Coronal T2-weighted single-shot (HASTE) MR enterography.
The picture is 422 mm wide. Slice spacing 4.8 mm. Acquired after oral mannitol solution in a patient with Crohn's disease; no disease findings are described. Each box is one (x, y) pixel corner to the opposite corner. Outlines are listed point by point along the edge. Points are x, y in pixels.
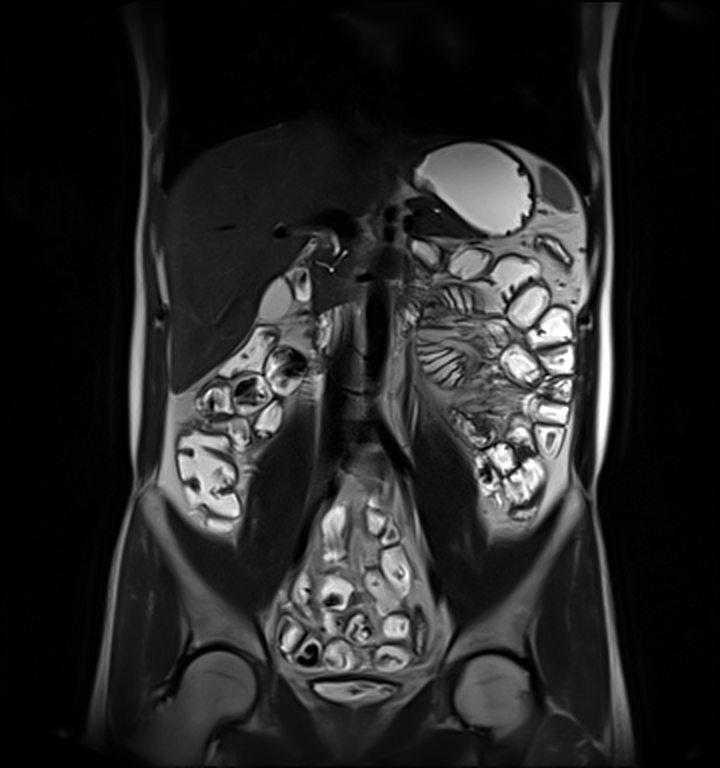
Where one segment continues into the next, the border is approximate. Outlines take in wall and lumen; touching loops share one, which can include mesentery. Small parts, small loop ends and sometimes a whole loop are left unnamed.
{"stomach": "box (408, 140) to (535, 239)", "duodenum": "outline 308,236 317,236 319,247 309,262 313,280 311,299 300,303 294,299 284,272 300,257; outline 342,302 353,304 353,311 343,318 331,353 320,357 306,337 304,318; outline 410,236 437,240 445,255 441,267 431,274 433,289 417,316 417,325 408,329 398,323 394,304 396,300 412,297 410,290 402,285 412,263 406,249", "small intestine (jejunum and ileum)": "outline 276,342 311,352 309,365 323,374 323,387 317,397 303,391 288,395 283,400 279,429 262,441 246,461 234,455 232,438 225,431 200,419 194,398 216,374 233,380 246,372 263,372 262,362; outline 370,498 397,526 399,541 413,568 405,607 411,624 411,651 417,657 391,675 373,669 334,673 323,667 300,667 278,649 278,610 288,599 292,580 302,568 318,575 322,567 320,520 334,504 343,504 349,514 347,559 337,573 362,589 362,570 378,561 380,551 380,542 364,529 362,512, excluding the area inside outline 366,598 371,602 371,607 379,618 379,633 381,634 381,641 376,641 376,634 374,633 372,620 370,619 370,616 362,609 362,604; outline 454,246 487,248 495,254 489,275 471,284 477,305 484,312 505,314 508,302 516,294 543,280 551,292 551,303 567,306 573,316 575,385 563,445 557,455 541,460 545,466 543,479 531,497 509,509 480,493 472,471 472,450 448,419 456,394 432,383 422,373 416,355 416,326 434,284 456,281 442,269 446,250, excluding the area inside outline 462,320 477,320 467,339 460,339 452,333 454,326 and outline 506,388 519,388 523,392 517,409 511,413 504,413 494,403 496,394", "ascending colon": "box (174, 420) to (241, 521); outline 258,324 269,324 277,332 273,347 267,350 261,362 263,371 246,371 233,379 220,377 220,364 246,345", "transverse colon": "outline 508,252 539,260 541,275 509,298 505,313 488,313 478,305 472,284 476,280 485,280 496,258; outline 540,232 555,236 563,244 573,258 571,267 564,267 549,253 534,249 532,240", "descending colon": "outline 546,470 547,483 545,484 541,501 537,506 537,513 527,521 510,519 508,512 520,502 525,502 532,497 534,490 542,483", "sigmoid colon": "box (410, 604) to (429, 655)"}